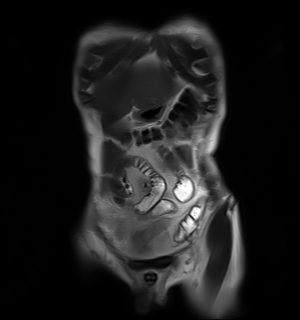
Coronal T2-weighted single-shot (HASTE) MR enterography: 5 images, anterior to posterior.
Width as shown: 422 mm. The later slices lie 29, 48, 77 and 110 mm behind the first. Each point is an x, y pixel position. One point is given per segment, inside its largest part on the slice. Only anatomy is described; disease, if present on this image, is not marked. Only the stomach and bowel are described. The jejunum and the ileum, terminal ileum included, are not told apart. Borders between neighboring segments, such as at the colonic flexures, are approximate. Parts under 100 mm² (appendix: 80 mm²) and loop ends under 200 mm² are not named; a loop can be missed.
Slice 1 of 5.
Stomach (150, 115), small intestine (168, 206), transverse colon (185, 112), sigmoid colon (189, 223).
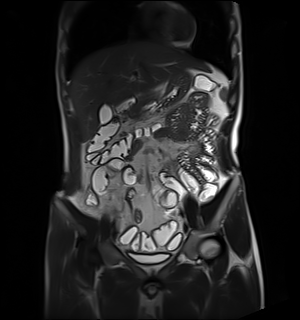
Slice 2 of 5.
Stomach (180, 83), small intestine (208, 174), transverse colon (121, 149), descending colon (208, 189), sigmoid colon (176, 241).
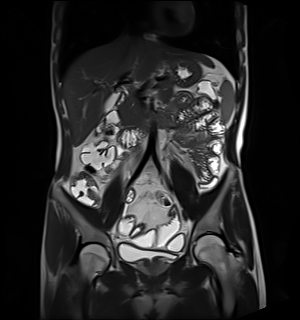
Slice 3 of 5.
Stomach (187, 72), duodenum (128, 138), small intestine (214, 165), cecum (79, 187), ascending colon (88, 171), transverse colon (97, 155), descending colon (211, 94), sigmoid colon (177, 244).
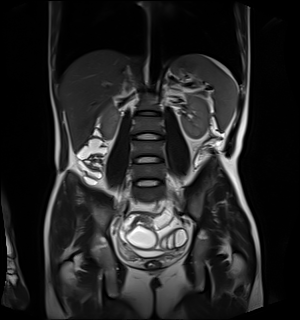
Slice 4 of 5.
Small intestine (160, 218), ascending colon (95, 145), descending colon (215, 136), sigmoid colon (143, 237), rectum (153, 265).
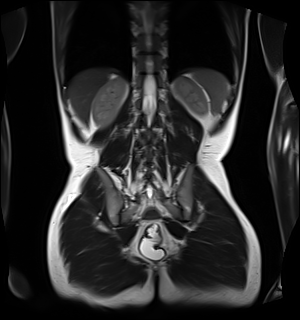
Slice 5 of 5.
Rectum (150, 245).
Course from stomach to rectum: stomach on slices 1, 2 and 3; duodenum on slice 3; small intestine on slices 1, 2, 3 and 4; cecum on slice 3; ascending colon on slices 3 and 4; transverse colon on slices 1, 2 and 3; descending colon on slices 2, 3 and 4; sigmoid colon on slices 1, 2, 3 and 4; rectum on slices 4 and 5.